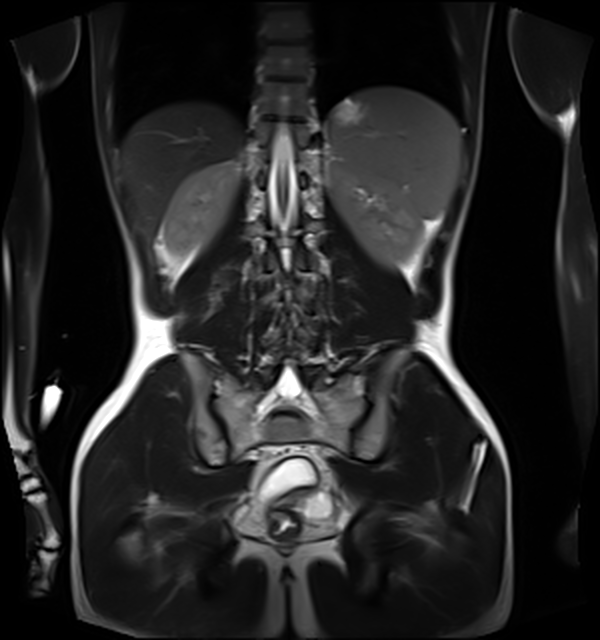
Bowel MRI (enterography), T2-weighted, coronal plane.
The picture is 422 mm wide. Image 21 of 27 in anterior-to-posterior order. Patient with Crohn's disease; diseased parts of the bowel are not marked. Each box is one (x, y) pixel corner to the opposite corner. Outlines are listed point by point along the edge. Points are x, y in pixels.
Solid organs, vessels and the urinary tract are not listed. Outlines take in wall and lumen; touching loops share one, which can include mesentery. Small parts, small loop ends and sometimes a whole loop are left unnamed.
Seen on this image: the stomach to the left of the midline, the sigmoid colon and the rectum.
The stomach is seen at box (330, 96) to (367, 125).
The sigmoid colon appears in 2 parts: outline 286,456 307,456 311,459 305,460 305,467 299,474 295,487 271,499 260,499 258,486 266,470; box (300, 490) to (333, 521).
The rectum is seen at outline 306,460 313,460 317,466 319,485 313,491 304,493 293,506 303,520 303,529 293,541 274,541 266,531 268,502 298,485 298,478 306,467.